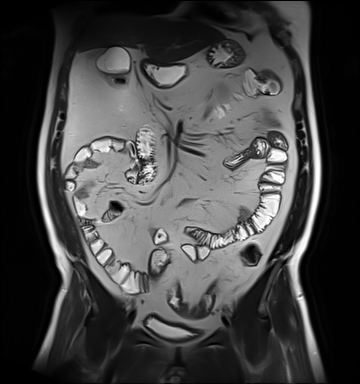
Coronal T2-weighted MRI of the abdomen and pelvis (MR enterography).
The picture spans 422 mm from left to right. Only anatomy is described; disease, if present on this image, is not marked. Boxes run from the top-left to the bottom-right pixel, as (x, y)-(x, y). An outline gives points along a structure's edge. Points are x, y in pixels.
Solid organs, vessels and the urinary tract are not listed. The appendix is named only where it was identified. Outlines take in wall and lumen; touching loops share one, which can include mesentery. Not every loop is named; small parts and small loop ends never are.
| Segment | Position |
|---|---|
| stomach | box (139, 59)-(188, 88); box (205, 39)-(246, 68) |
| small intestine | outline (141, 125) (149, 125) (155, 131) (153, 159) (157, 165) (157, 173) (148, 184) (133, 185) (129, 183) (124, 176) (125, 170) (130, 166) (127, 161) (128, 156) (107, 150) (98, 152) (91, 158) (94, 162) (99, 163) (98, 165) (82, 168) (81, 174) (76, 178) (78, 187) (75, 190) (83, 189) (86, 192) (86, 197) (82, 200) (88, 209) (85, 215) (91, 221) (93, 228) (98, 230) (107, 246) (111, 248) (115, 260) (120, 260) (123, 263) (128, 262) (131, 265) (132, 270) (140, 270) (147, 273) (149, 293) (129, 295) (122, 291) (111, 278) (107, 276) (105, 270) (97, 263) (85, 245) (85, 239) (81, 229) (82, 223) (79, 221) (79, 217) (75, 213) (75, 209) (71, 202) (72, 192) (63, 184) (63, 173) (75, 158) (76, 151) (91, 138) (114, 135) (133, 140) (134, 133); box (101, 201)-(125, 222); box (152, 227)-(168, 244); outline (271, 130) (279, 132) (288, 144) (287, 168) (285, 170) (285, 181) (280, 193) (279, 211) (261, 233) (254, 233) (243, 240) (238, 239) (225, 247) (211, 249) (210, 253) (204, 260) (199, 260) (196, 263) (190, 261) (181, 250) (181, 244) (202, 245) (203, 243) (184, 234) (184, 227) (195, 226) (223, 235) (225, 230) (237, 220) (239, 216) (238, 207) (240, 205) (248, 208) (251, 212) (255, 209) (260, 200) (257, 182) (264, 170) (266, 161) (263, 158) (251, 158) (235, 171) (231, 171) (225, 167) (222, 162) (226, 156) (232, 156) (236, 152) (244, 150) (253, 139) (257, 136) (264, 137) |
| transverse colon | box (95, 46)-(131, 86); outline (222, 104) (228, 104) (230, 106) (229, 112) (224, 117) (208, 122) (207, 117) (211, 111); box (233, 91)-(244, 101); box (240, 67)-(283, 97) |
| sigmoid colon | box (148, 246)-(170, 280); outline (214, 279) (217, 280) (215, 287) (217, 290) (216, 297) (210, 313) (203, 318) (194, 320) (185, 317) (180, 318) (166, 304) (165, 293) (177, 281) (179, 281) (182, 300) (187, 302) (189, 307) (193, 307) (201, 299) (201, 296) (206, 292); box (240, 242)-(264, 266) |